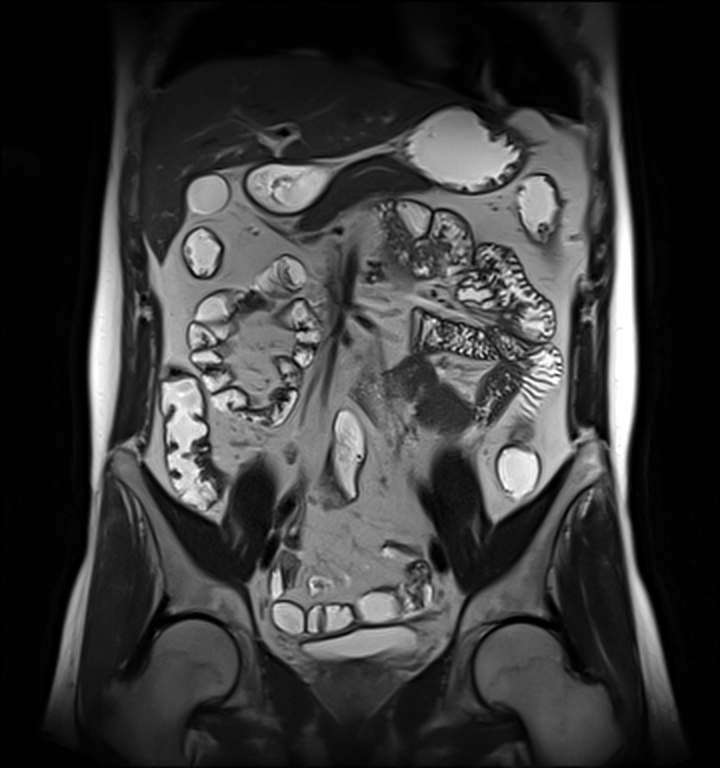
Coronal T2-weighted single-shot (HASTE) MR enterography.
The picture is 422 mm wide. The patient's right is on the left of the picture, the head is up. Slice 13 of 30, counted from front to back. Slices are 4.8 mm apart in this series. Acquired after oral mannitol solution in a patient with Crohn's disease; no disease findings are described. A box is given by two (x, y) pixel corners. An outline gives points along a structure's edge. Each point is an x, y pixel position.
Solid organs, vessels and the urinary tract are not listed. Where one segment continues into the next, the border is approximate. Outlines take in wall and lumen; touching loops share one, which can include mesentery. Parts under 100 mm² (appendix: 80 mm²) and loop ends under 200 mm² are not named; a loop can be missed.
Seen on this image: the stomach on both sides of the midline, the duodenum, the jejunum/ileum on both sides of the midline, the cecum to the right of the midline, the ascending colon to the right of the midline, the transverse colon to the right of the midline, the descending colon to the left of the midline and the sigmoid colon.
The stomach lies in 2 separate regions: box (242, 158)-(333, 217); box (400, 104)-(529, 195).
The duodenum occupies outline (386, 200) (395, 202) (409, 239) (416, 244) (425, 244) (433, 256) (433, 265) (425, 268) (427, 271) (423, 277) (394, 279) (386, 267) (386, 220) (376, 217) (372, 211) (374, 204).
The jejunum/ileum appears in 4 parts: outline (280, 254) (293, 254) (307, 268) (309, 279) (295, 295) (317, 304) (321, 341) (311, 365) (303, 372) (299, 399) (287, 421) (277, 427) (262, 427) (233, 413) (216, 411) (208, 403) (200, 374) (190, 363) (184, 332) (198, 300) (220, 288) (249, 288) (258, 272), not counting the area inside outline (280, 300) (287, 301) (273, 314) (273, 319) (280, 328) (293, 334) (293, 347) (291, 353) (273, 356) (281, 385) (267, 394) (265, 403) (258, 403) (236, 383) (236, 374) (226, 363) (226, 344) (236, 333) (240, 318) (254, 312) (269, 312); outline (202, 442) (211, 444) (211, 459) (227, 476) (227, 485) (219, 499) (220, 488) (214, 483) (212, 472) (202, 463) (202, 460) (196, 453) (198, 446); outline (296, 518) (301, 522) (301, 543) (295, 552) (299, 569) (293, 585) (283, 594) (286, 600) (304, 608) (316, 602) (353, 602) (372, 588) (401, 584) (402, 564) (380, 555) (382, 544) (395, 540) (417, 548) (429, 564) (435, 592) (433, 607) (405, 621) (385, 625) (360, 623) (333, 635) (292, 637) (278, 631) (270, 621) (268, 572) (284, 549) (282, 536) (288, 524); outline (404, 198) (432, 208) (457, 210) (469, 222) (478, 242) (509, 246) (521, 260) (529, 281) (551, 300) (557, 318) (553, 343) (563, 354) (565, 369) (561, 383) (533, 419) (516, 419) (516, 414) (508, 411) (489, 427) (472, 425) (459, 435) (444, 435) (416, 421) (413, 399) (384, 395) (384, 376) (410, 353) (412, 308) (421, 306) (444, 318) (478, 323) (478, 318) (454, 299) (454, 288) (447, 281) (439, 277) (428, 279) (434, 256) (423, 239) (408, 233) (396, 205), not counting the area inside outline (444, 352) (491, 364) (479, 378) (473, 399) (464, 399) (449, 383) (440, 379) (438, 364) (432, 361) (432, 356).
Cecum: box (164, 448)-(219, 509).
The ascending colon appears in 2 parts: box (156, 364)-(209, 451); outline (208, 262) (217, 264) (219, 268) (217, 275) (214, 275) (211, 279) (202, 279) (201, 281) (194, 279) (192, 275) (194, 268) (203, 266).
The transverse colon occupies box (180, 226)-(223, 273).
Descending colon, 2 separate parts: box (494, 418)-(541, 499); box (516, 172)-(565, 259).
Sigmoid colon: box (324, 410)-(367, 507).